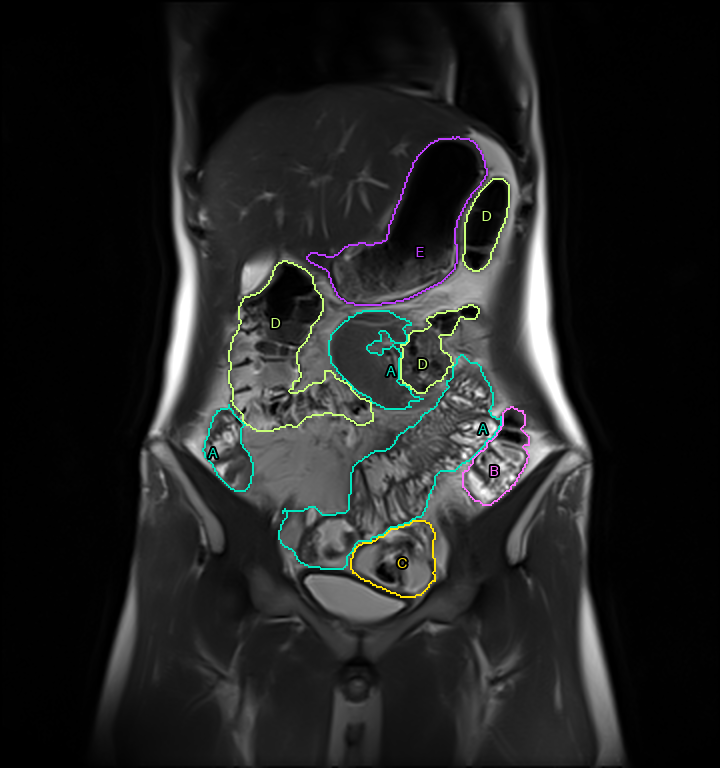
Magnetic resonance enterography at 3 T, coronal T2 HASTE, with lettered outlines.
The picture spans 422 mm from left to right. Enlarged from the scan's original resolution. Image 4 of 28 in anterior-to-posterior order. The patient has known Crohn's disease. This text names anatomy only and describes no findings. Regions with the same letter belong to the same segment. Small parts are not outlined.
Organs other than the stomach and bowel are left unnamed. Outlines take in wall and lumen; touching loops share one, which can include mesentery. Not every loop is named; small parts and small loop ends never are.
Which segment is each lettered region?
A: small intestine (jejunum and ileum)
B: descending colon
C: sigmoid colon
D: transverse colon
E: stomach